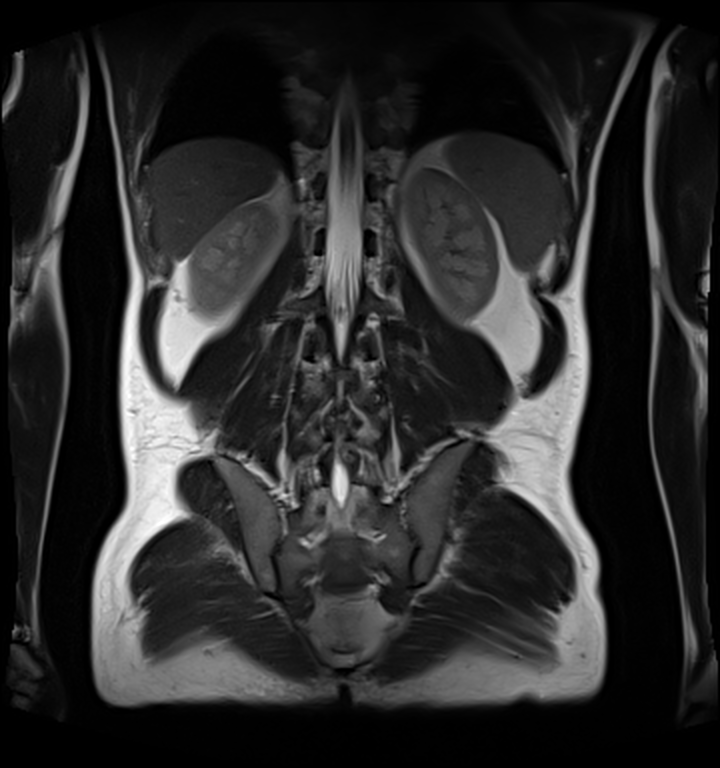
Coronal T2-weighted single-shot (HASTE) MR enterography.
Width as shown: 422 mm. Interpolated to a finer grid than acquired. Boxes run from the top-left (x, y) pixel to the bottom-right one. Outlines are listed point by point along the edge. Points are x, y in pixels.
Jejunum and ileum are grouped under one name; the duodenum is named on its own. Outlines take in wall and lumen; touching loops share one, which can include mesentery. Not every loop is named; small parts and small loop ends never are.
This image shows no part of the stomach, small intestine, colon or rectum.